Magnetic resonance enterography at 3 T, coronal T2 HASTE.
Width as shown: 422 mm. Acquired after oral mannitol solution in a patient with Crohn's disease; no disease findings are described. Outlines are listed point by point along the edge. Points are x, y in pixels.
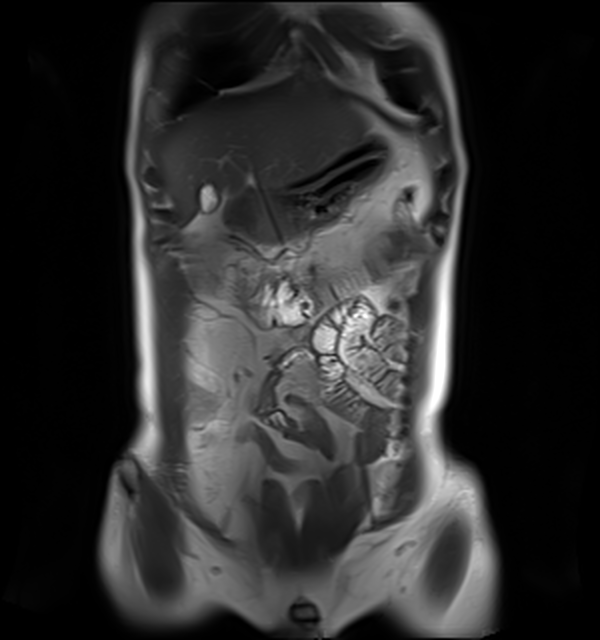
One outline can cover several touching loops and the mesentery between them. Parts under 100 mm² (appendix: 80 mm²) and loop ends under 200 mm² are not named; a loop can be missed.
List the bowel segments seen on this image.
Seen on this image: the stomach on both sides of the midline, the small intestine on both sides of the midline, the transverse colon on both sides of the midline and the sigmoid colon to the left of the midline.
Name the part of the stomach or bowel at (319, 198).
Stomach.
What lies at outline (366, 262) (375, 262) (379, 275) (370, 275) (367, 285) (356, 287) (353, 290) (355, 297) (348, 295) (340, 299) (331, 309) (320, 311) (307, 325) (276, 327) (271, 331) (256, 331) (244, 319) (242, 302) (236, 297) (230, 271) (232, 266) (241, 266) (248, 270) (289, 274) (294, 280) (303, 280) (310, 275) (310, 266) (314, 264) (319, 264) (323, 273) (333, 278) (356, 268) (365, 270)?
Transverse colon.
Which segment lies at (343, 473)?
Small intestine.
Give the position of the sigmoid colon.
Outline (388, 466) (395, 466) (395, 475) (391, 480) (391, 485) (386, 487) (384, 485) (384, 470).